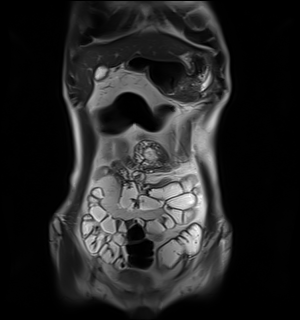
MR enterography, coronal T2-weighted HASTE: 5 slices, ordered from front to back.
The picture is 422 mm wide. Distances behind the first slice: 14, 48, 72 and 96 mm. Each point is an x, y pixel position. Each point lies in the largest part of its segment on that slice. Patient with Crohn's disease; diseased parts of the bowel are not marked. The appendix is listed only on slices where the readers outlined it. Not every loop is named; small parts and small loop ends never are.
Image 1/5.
Stomach (190, 83), small bowel (191, 201), transverse colon (129, 108), descending colon (190, 239), sigmoid colon (140, 250).
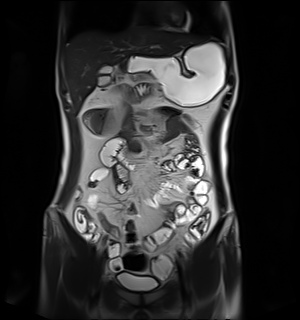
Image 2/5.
Stomach (206, 65), small bowel (198, 163), transverse colon (101, 122), descending colon (200, 226), sigmoid colon (161, 266).
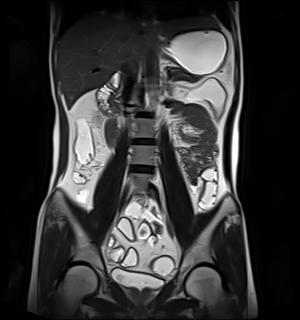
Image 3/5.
Stomach (201, 52), duodenum (108, 93), small bowel (194, 189), cecum (78, 179), ascending colon (84, 149), transverse colon (210, 89), descending colon (207, 198), sigmoid colon (163, 266).
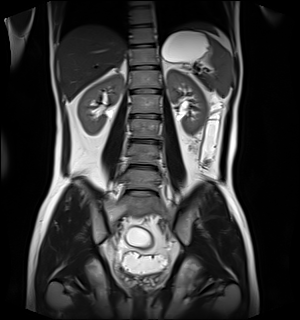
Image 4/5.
Stomach (189, 47), descending colon (208, 145), sigmoid colon (133, 263), rectum (137, 237).
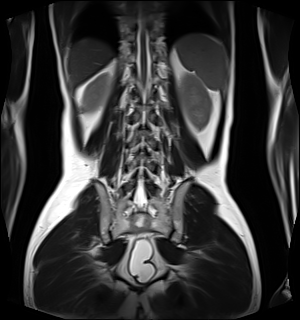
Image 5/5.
Rectum (140, 267).
In order along the tract: stomach (images 1, 2, 3 and 4); duodenum (image 3); small bowel (images 1, 2 and 3); cecum (image 3); ascending colon (image 3); transverse colon (images 1, 2 and 3); descending colon (images 1, 2, 3 and 4); sigmoid colon (images 1, 2, 3 and 4); rectum (images 4 and 5).